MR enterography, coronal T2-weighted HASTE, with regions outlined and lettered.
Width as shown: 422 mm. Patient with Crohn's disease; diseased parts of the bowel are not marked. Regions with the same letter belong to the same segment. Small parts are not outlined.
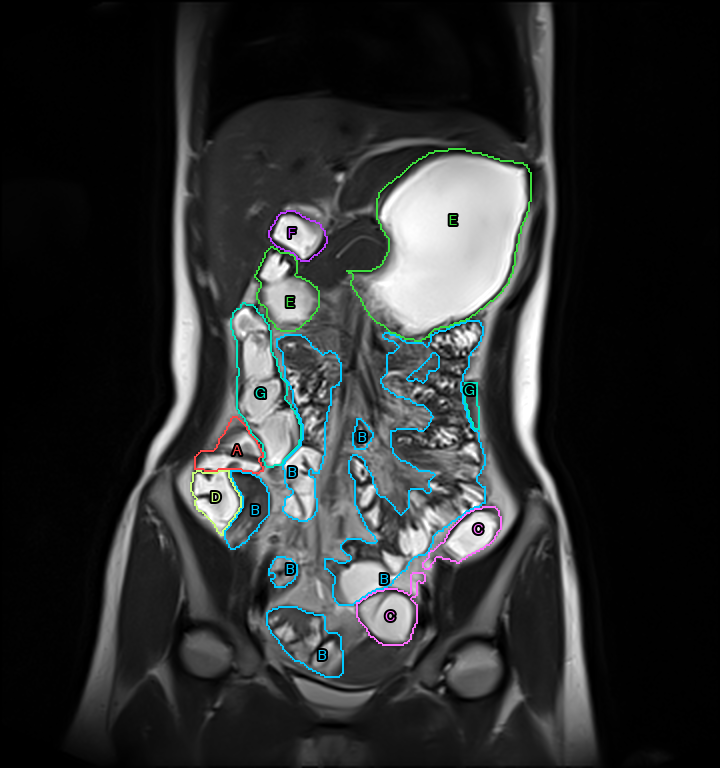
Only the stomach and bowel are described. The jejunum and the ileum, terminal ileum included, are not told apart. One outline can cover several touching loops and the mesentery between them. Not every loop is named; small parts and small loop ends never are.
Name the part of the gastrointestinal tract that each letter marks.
A: ascending colon
B: small intestine (jejunum and ileum)
C: sigmoid colon
D: cecum
E: stomach
F: duodenum
G: transverse colon